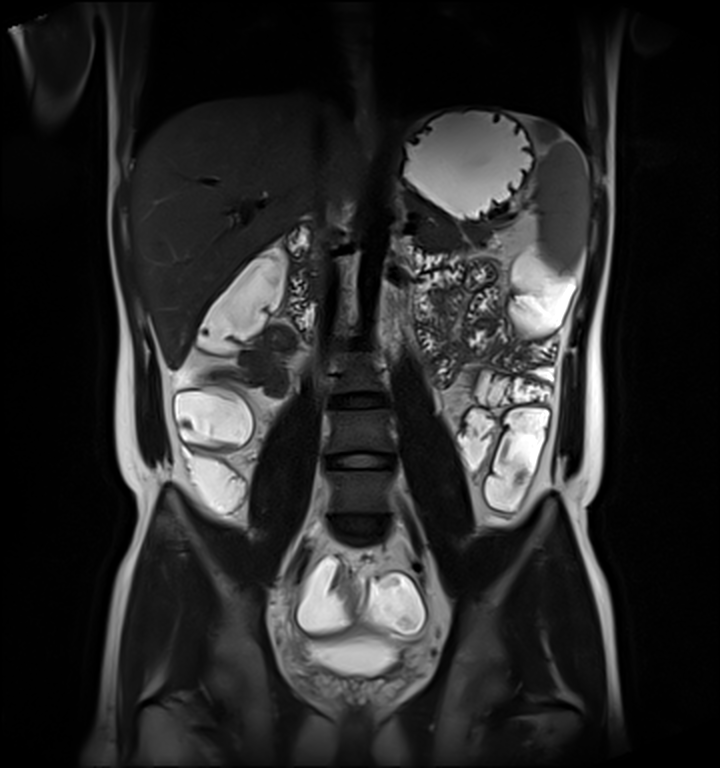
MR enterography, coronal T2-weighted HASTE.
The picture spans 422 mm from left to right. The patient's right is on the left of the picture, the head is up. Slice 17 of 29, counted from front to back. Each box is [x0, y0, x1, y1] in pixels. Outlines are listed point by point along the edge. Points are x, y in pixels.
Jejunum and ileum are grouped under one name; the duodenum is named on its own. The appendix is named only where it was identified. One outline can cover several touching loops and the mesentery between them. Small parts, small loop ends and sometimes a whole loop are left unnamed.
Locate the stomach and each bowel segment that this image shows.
The stomach lies at box [398, 106, 535, 221].
The duodenum occupies box [282, 222, 317, 343].
The small intestine appears in 2 parts: outline 274,324 285,326 295,340 295,349 291,353 277,356 289,378 289,387 283,397 266,397 259,389 244,387 221,375 213,381 204,377 206,368 233,366 236,356 244,348 253,346 266,328; outline 410,244 432,252 449,250 495,258 499,262 503,315 513,335 522,342 553,338 559,344 551,397 545,403 506,407 497,418 489,455 477,471 466,469 456,447 460,416 474,403 470,382 465,373 460,373 449,387 438,389 414,337 412,276 406,265 406,248.
The cecum lies at box [186, 454, 245, 515].
The ascending colon appears in 2 parts: box [172, 378, 255, 465]; outline 274,244 287,262 279,309 237,355 214,357 198,351 194,336 208,306 256,254.
The descending colon appears in 2 parts: box [482, 404, 551, 519]; box [504, 248, 577, 341].
The sigmoid colon occupies box [294, 554, 429, 639].